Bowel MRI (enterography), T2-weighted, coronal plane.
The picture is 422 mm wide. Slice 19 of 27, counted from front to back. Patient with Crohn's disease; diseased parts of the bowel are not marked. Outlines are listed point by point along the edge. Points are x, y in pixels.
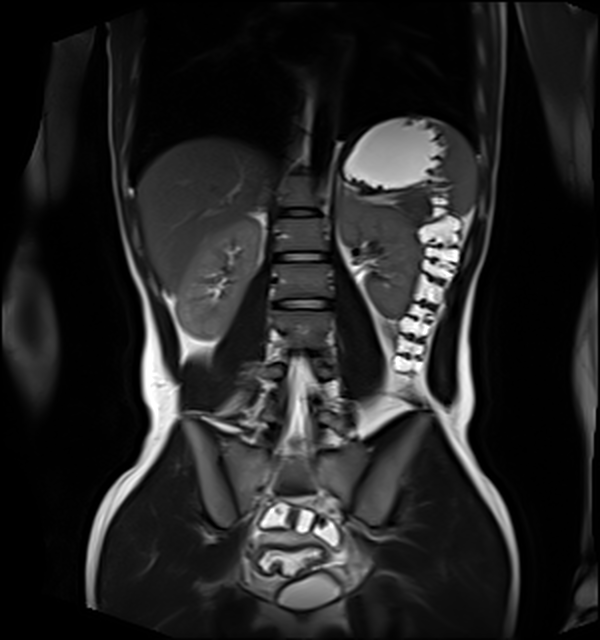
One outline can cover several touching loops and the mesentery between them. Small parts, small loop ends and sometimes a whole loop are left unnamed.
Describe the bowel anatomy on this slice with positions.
The slice passes through the stomach on the patient's left, the small bowel, the descending colon on the patient's left, the sigmoid colon on both sides of the midline and the rectum.
The stomach occupies outline 390,116 423,116 439,126 447,153 437,177 431,183 391,193 372,191 344,181 340,175 340,162 348,146 370,124.
Small bowel: outline 304,542 325,544 327,559 319,565 312,565 303,573 289,577 280,577 275,569 271,577 262,577 254,569 254,562 262,544 299,546.
The descending colon lies at outline 434,192 447,194 451,213 463,222 461,263 447,286 427,338 423,371 407,391 396,393 392,369 394,336 398,333 396,324 410,303 418,262 422,257 422,246 414,234 430,215 430,196.
The sigmoid colon lies at outline 282,500 333,516 347,534 349,561 339,569 322,571 318,566 332,557 325,543 291,529 262,529 258,525 258,516 274,502.
The rectum is seen at outline 316,570 331,572 341,582 343,595 339,601 305,613 282,609 274,601 274,592 280,586 289,584 300,574.